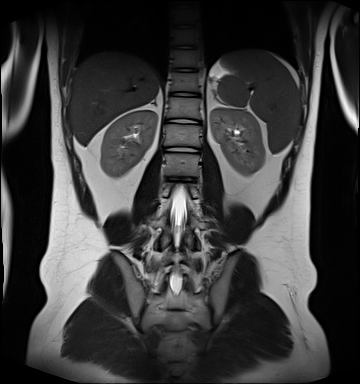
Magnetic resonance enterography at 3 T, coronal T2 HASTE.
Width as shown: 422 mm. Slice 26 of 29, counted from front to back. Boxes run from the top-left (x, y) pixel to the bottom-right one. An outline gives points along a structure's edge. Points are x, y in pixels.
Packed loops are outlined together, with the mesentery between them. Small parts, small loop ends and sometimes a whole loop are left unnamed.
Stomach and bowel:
- Stomach: outline 217,58 220,59 219,64 221,68 229,71 229,74 226,74 218,79 214,79 207,75 207,71